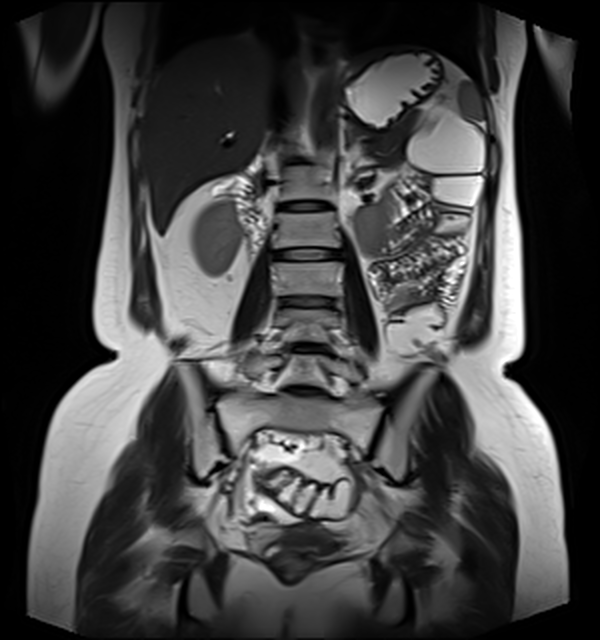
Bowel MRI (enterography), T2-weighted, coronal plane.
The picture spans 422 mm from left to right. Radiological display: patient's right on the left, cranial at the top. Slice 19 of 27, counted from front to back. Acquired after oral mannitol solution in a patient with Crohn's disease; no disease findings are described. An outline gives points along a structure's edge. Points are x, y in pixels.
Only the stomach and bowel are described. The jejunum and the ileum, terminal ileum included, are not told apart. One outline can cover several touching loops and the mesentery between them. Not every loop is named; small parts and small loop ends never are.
{"stomach": "outline (404, 50) (433, 52) (443, 64) (443, 81) (427, 101) (410, 107) (385, 129) (372, 129) (360, 123) (344, 107) (342, 88) (370, 62)", "duodenum": "outline (256, 154) (263, 154) (263, 167) (253, 180) (253, 193) (269, 224) (269, 233) (257, 255) (250, 259) (246, 255) (246, 238) (242, 235) (234, 202) (229, 197) (212, 197) (210, 186) (222, 176) (241, 172)", "small bowel": "outline (254, 490) (273, 498) (277, 507) (271, 513) (250, 513) (246, 500); outline (262, 430) (299, 434) (306, 442) (310, 436) (315, 436) (321, 440) (321, 447) (304, 449) (299, 457) (294, 457) (287, 463) (271, 459) (254, 461) (250, 457) (250, 450) (256, 447) (256, 434); outline (418, 172) (427, 176) (427, 193) (433, 206) (429, 233) (440, 240) (463, 238) (467, 248) (467, 267) (453, 307) (444, 309) (435, 299) (430, 299) (414, 303) (399, 313) (388, 313) (374, 297) (368, 281) (368, 266) (384, 257) (382, 248) (392, 235) (390, 222) (396, 211) (395, 205) (391, 213) (384, 207) (382, 190) (386, 182)", "descending colon": "outline (430, 300) (435, 300) (447, 312) (441, 339) (413, 357) (394, 353) (384, 339) (388, 314) (399, 314) (414, 304); outline (436, 108) (451, 110) (477, 124) (485, 134) (487, 146) (483, 187) (471, 210) (469, 229) (463, 237) (455, 239) (440, 239) (430, 233) (434, 206) (430, 203) (428, 176) (416, 171) (406, 159) (406, 148) (412, 134) (424, 123) (428, 112)", "sigmoid colon": "outline (276, 466) (291, 466) (308, 478) (328, 484) (338, 478) (347, 478) (353, 490) (351, 513) (341, 521) (316, 521) (290, 515) (273, 497) (256, 491) (252, 481) (256, 470)", "rectum": "outline (272, 542) (283, 544) (286, 556) (301, 558) (309, 562) (303, 564) (303, 569) (297, 577) (288, 581) (284, 570) (271, 559) (269, 561) (266, 559) (264, 546)"}